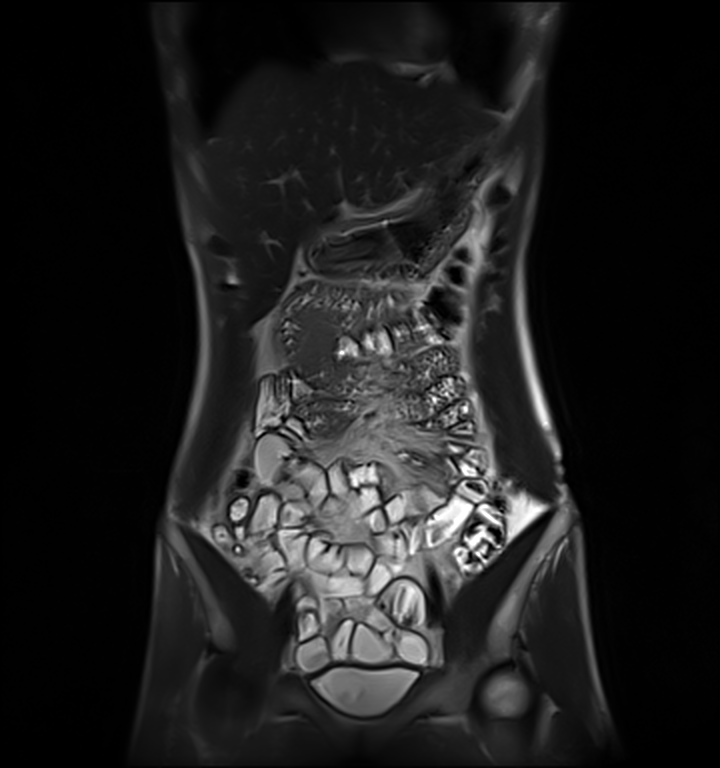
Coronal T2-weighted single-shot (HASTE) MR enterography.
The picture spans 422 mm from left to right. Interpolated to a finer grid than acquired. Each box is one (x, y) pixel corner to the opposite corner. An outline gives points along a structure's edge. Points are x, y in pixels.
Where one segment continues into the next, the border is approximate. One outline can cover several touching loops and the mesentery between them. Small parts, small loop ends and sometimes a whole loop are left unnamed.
This slice shows the stomach, the small bowel on both sides, the cecum on the right side, the transverse colon on both sides, the descending colon on the left side and the sigmoid colon.
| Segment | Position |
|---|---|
| stomach | outline 472,148 487,148 493,159 489,173 471,194 469,227 421,281 396,281 374,287 361,279 326,277 308,267 304,261 308,238 330,218 335,216 342,224 355,228 382,216 419,216 432,205 440,184 456,171 |
| small bowel | outline 308,280 346,288 399,290 405,294 401,309 409,310 407,315 337,338 338,360 363,360 355,396 359,411 339,437 312,439 307,444 307,455 312,460 322,466 336,458 358,464 370,460 383,464 381,489 386,498 427,482 428,476 400,461 398,452 431,454 440,447 442,438 437,433 416,429 398,415 402,380 386,364 417,336 424,342 447,342 453,346 459,354 459,371 467,380 467,395 477,424 475,443 487,454 491,489 449,541 435,549 418,551 375,596 375,605 396,630 413,630 429,642 431,659 425,665 410,665 399,659 373,665 344,661 330,663 313,673 300,671 294,661 294,588 288,585 268,599 244,577 234,555 238,540 246,535 248,498 258,489 252,448 264,434 278,431 284,418 296,409 294,402 298,398 313,396 316,391 288,367 288,358 274,341 274,332 284,317 286,298, minus the area inside outline 344,512 349,512 365,524 371,536 371,543 340,543 334,539 329,529 320,525 322,520 335,518 and outline 354,606 363,606 365,608 363,617 361,619 356,619 355,617 348,615 350,608 353,608 |
| cecum | box (210, 496) to (249, 551) |
| transverse colon | outline 286,368 293,370 296,378 313,386 315,391 313,395 298,397 293,402 295,409 275,429 256,439 248,431 252,386 260,376 279,374; outline 456,246 465,246 473,254 463,298 463,321 459,325 442,335 434,323 427,331 416,333 387,355 367,359 336,357 338,338 355,336 368,326 409,320 416,304 425,300 428,292 444,281 444,266 |
| descending colon | box (460, 504) to (507, 563) |
| sigmoid colon | outline 398,576 413,576 425,588 431,602 425,627 400,629 376,605 376,596; outline 456,542 477,564 473,573 460,575 454,569 448,552 |